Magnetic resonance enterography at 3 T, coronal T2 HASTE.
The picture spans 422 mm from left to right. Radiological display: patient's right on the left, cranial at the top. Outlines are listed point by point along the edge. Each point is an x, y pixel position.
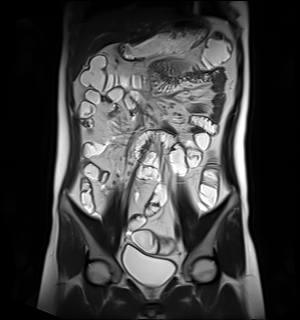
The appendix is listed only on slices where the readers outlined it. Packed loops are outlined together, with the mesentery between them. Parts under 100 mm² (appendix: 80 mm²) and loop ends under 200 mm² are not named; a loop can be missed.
This slice shows the stomach on both sides of the midline, the small bowel on both sides of the midline, the transverse colon on both sides of the midline, the descending colon to the left of the midline and the sigmoid colon.
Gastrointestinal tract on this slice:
- Stomach: outline 192,16 205,19 210,25 210,30 207,36 199,44 192,47 186,52 182,54 160,54 133,61 125,60 119,54 118,46 120,43 141,41 162,30 177,19
- Small bowel: outline 116,87 120,87 125,91 128,91 132,88 139,91 141,96 152,107 153,115 157,121 155,122 148,114 143,113 138,107 136,108 134,118 132,119 130,112 121,99 117,102 117,112 113,117 110,118 108,117 108,113 111,110 111,105 103,101 96,105 95,112 92,115 94,121 94,125 91,129 92,133 88,134 88,130 81,124 78,114 78,107 83,100 84,92 87,89 93,89 101,94 105,94 106,92; outline 94,141 109,141 109,144 103,152 88,159 98,166 100,169 108,171 109,177 103,184 104,188 108,192 106,195 104,193 103,190 100,189 101,183 97,180 90,180 95,208 93,213 90,213 84,207 80,197 80,181 84,175 79,170 79,163 83,159 83,144 85,142; outline 168,57 185,60 189,65 187,69 189,72 210,71 217,67 224,68 226,79 223,92 225,99 218,124 219,129 215,135 211,137 209,146 203,151 202,159 199,165 190,169 183,177 177,176 167,165 164,168 160,169 162,174 160,182 166,187 167,201 152,216 147,218 145,224 135,229 133,232 126,234 125,231 128,229 128,223 131,217 134,214 144,212 145,203 157,185 156,180 138,180 133,174 133,149 137,137 144,130 161,129 164,122 166,122 176,131 178,140 183,143 192,136 192,133 187,131 191,128 191,125 188,122 191,114 188,111 187,107 192,103 203,103 207,106 204,115 208,116 212,112 212,99 215,93 212,90 211,81 202,83 182,81 168,91 158,93 152,90 150,75 148,73 149,65 155,60, minus the area inside outline 156,139 158,139 159,141 159,144 162,152 166,154 167,161 165,158 159,155 154,150 150,149 151,145
- Transverse colon: outline 101,53 104,54 107,58 106,70 109,73 115,75 122,74 126,76 132,74 141,75 145,79 142,88 136,89 129,87 124,89 120,86 116,86 107,91 98,91 82,85 79,81 79,77 82,71 87,67 89,59 94,55; outline 214,31 220,31 231,42 232,51 230,57 210,70 189,71 188,69 191,65 193,66 199,62 198,60 205,42
- Descending colon: outline 208,150 213,150 215,152 215,157 217,159 216,162 219,168 218,189 216,189 214,186 200,185 202,169 207,164 207,160 209,158 207,155
- Sigmoid colon: outline 138,229 149,229 160,239 172,239 175,244 174,250 168,255 146,253 137,246 130,237 131,234; outline 199,184 201,187 214,187 216,190 219,189 218,198 209,209 207,208 205,210 202,210 197,208 199,206 197,202 200,200 198,196